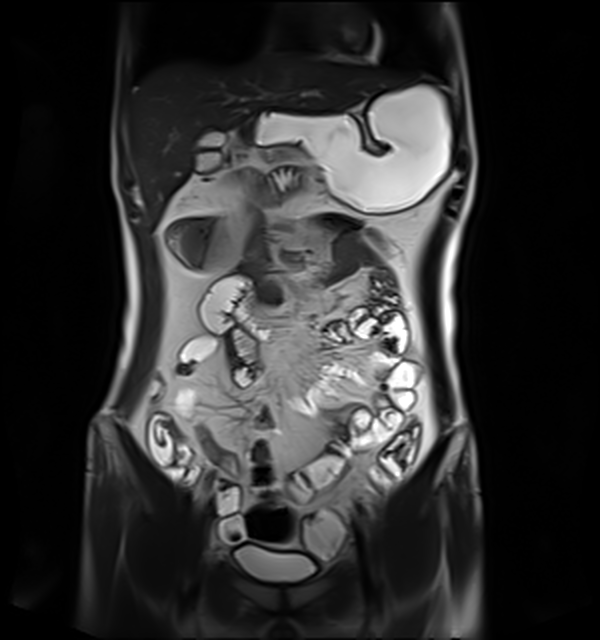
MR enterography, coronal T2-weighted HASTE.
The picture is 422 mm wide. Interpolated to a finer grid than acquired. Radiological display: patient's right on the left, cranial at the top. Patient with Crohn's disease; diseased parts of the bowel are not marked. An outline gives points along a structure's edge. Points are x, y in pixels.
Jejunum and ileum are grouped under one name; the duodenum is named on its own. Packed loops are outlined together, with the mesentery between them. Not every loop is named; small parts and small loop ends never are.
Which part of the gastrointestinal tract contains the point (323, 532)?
Sigmoid colon.
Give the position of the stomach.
Outline 422,80 445,90 451,100 455,151 447,179 423,203 411,209 389,215 358,213 328,195 318,168 303,151 291,145 256,147 250,141 252,122 264,108 281,108 300,114 349,112 363,126 362,114 372,96, minus the area inside outline 366,132 367,135 369,136 369,139 371,140 371,143 373,144 373,147 370,147 368,145 368,142 366,141.
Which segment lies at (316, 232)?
Transverse colon.
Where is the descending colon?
Outline 414,418 423,428 419,453 403,477 397,483 390,483 382,473 378,452.
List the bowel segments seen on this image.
Seen on this image: the stomach, the small intestine on both sides, the transverse colon on both sides, the descending colon on the left side and the sigmoid colon.